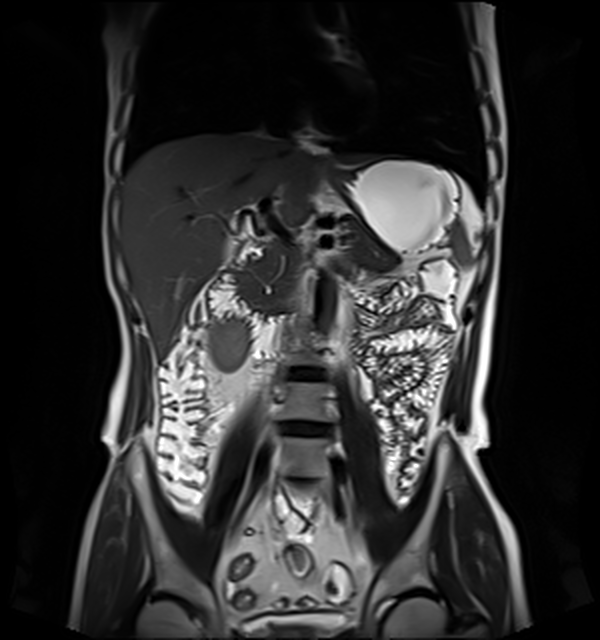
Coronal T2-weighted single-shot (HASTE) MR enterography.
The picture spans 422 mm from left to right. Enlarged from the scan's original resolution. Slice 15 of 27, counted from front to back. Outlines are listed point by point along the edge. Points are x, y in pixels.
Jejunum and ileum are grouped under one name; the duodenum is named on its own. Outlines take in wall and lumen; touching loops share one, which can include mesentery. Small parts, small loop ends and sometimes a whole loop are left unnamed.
The slice passes through the stomach to the left of the midline, the duodenum, the jejunum/ileum on both sides of the midline, the cecum to the right of the midline, the ascending colon to the right of the midline, the transverse colon to the right of the midline, the descending colon to the left of the midline and the sigmoid colon.
The stomach is seen at outline 380,158 415,158 447,168 455,176 461,188 461,205 457,219 439,245 417,255 400,255 386,247 344,201 340,193 344,176.
The duodenum occupies outline 246,236 263,242 265,253 261,259 244,265 237,272 241,297 252,308 266,314 295,314 293,325 284,327 281,332 281,347 273,361 252,357 248,330 239,319 218,321 208,319 206,315 204,292 210,280 228,265 240,240.
Jejunum/ileum, 5 separate parts: outline 230,402 233,409 225,418 221,431 205,438 217,442 208,449 198,441 202,435 202,424 210,409 208,406 227,406; outline 240,552 251,552 257,560 249,577 246,575 243,579 235,580 240,590 255,590 257,603 251,609 236,609 224,599 224,580 228,577 228,564; outline 258,360 273,362 275,371 265,383 259,386 261,388 259,391 254,389 250,395 248,393 248,376 250,368; outline 278,486 291,492 293,499 300,504 309,504 315,498 317,509 311,520 315,529 309,543 300,543 286,537 272,505 272,496; outline 386,276 411,276 419,291 435,302 439,325 453,336 449,367 443,374 433,405 425,410 425,429 407,438 403,446 403,461 393,473 386,471 386,448 380,439 374,414 358,395 358,378 352,373 354,362 350,355 350,338 356,327 352,290 368,280.
The cecum occupies outline 162,488 193,488 196,492 205,491 203,499 197,505 178,509.
The ascending colon lies at outline 184,322 201,328 199,343 205,354 201,367 207,378 209,409 197,441 209,450 209,473 199,491 193,487 164,487 156,475 154,446 158,443 160,417 156,368 176,341.
The transverse colon occupies outline 200,290 203,292 203,305 207,316 203,333 199,325 186,321 188,306.
Descending colon, 2 separate parts: outline 422,430 425,430 425,447 417,479 398,477 408,438; outline 440,254 447,256 459,270 459,287 455,296 455,315 459,325 453,333 440,325 438,306 431,297 424,295 416,275 416,268 422,260.
The sigmoid colon appears in 3 parts: outline 290,544 303,544 313,554 313,573 305,579 294,579 286,573 284,548; outline 332,560 343,562 353,574 355,595 345,605 326,603 324,588 320,583 324,568; outline 398,478 411,478 412,480 415,480 413,487 409,490 409,499 407,500 407,503 404,503 403,505 398,503 398,498 400,497.